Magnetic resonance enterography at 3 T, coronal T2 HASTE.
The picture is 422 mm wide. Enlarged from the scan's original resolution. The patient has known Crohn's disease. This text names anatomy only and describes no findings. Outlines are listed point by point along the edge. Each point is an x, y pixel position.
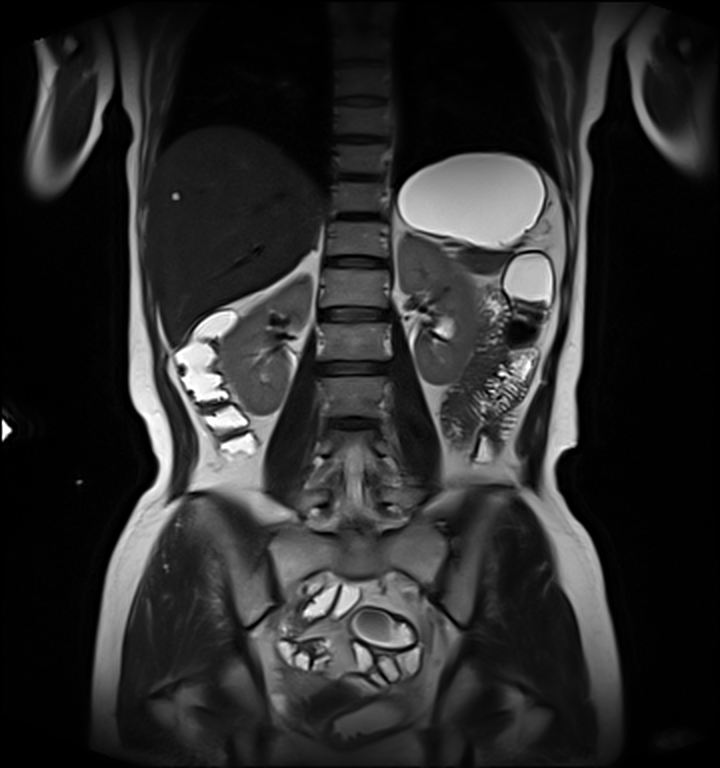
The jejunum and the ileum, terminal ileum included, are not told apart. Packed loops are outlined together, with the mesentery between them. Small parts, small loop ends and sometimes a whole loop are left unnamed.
This slice shows the stomach to the left of the midline, the small intestine on both sides of the midline, the ascending colon to the right of the midline, the descending colon to the left of the midline, the sigmoid colon and the rectum.
Stomach and bowel:
- Stomach: outline (476, 148) (523, 152) (537, 164) (547, 182) (547, 201) (539, 221) (517, 245) (505, 251) (480, 251) (420, 235) (408, 229) (396, 213) (396, 192) (408, 174)
- Small intestine: outline (316, 570) (331, 570) (346, 582) (361, 582) (363, 593) (339, 621) (320, 615) (309, 622) (312, 634) (333, 644) (331, 667) (323, 675) (310, 677) (274, 653) (274, 640) (280, 635) (282, 618) (292, 611) (298, 582); outline (352, 638) (386, 652) (409, 650) (416, 642) (423, 642) (427, 652) (423, 667) (417, 677) (398, 681) (375, 695) (350, 691) (338, 685) (336, 678) (358, 669) (358, 662) (350, 651); outline (482, 286) (503, 290) (509, 298) (509, 317) (503, 328) (505, 343) (510, 348) (531, 348) (537, 342) (539, 359) (521, 398) (523, 409) (515, 433) (502, 439) (500, 421) (489, 427) (482, 425) (463, 443) (454, 445) (448, 441) (440, 410) (446, 394) (454, 389) (476, 355) (476, 328) (482, 313) (476, 292)
- Ascending colon: outline (222, 308) (235, 308) (239, 319) (235, 327) (215, 340) (219, 357) (213, 367) (225, 376) (225, 389) (249, 416) (259, 438) (259, 451) (249, 461) (220, 457) (210, 432) (204, 429) (172, 369) (172, 352) (186, 341) (196, 320)
- Descending colon: outline (482, 426) (493, 426) (497, 430) (503, 440) (503, 449) (491, 465) (472, 467) (468, 460) (474, 449) (474, 436); outline (526, 248) (541, 250) (553, 258) (557, 295) (537, 341) (531, 347) (510, 347) (504, 333) (510, 317) (510, 298) (500, 289) (500, 278) (508, 260)
- Sigmoid colon: outline (358, 606) (379, 606) (405, 616) (417, 628) (417, 641) (409, 649) (386, 651) (354, 639) (346, 633) (346, 620)
- Rectum: outline (380, 694) (393, 694) (403, 702) (407, 719) (401, 727) (345, 747) (330, 745) (324, 739) (324, 728) (336, 714)